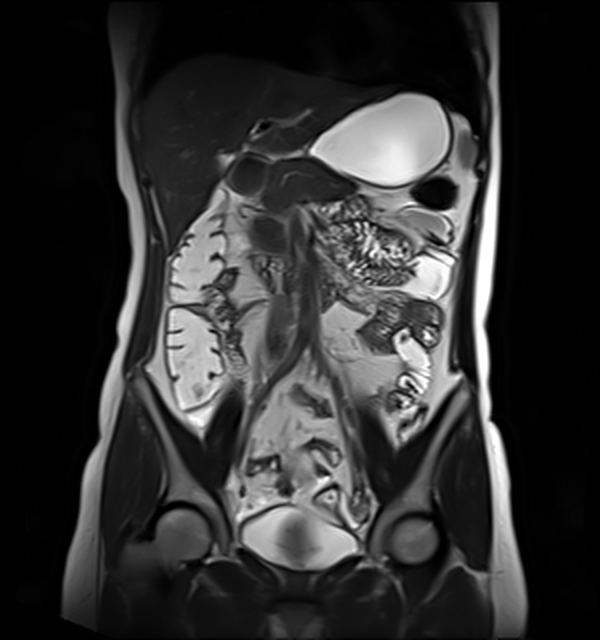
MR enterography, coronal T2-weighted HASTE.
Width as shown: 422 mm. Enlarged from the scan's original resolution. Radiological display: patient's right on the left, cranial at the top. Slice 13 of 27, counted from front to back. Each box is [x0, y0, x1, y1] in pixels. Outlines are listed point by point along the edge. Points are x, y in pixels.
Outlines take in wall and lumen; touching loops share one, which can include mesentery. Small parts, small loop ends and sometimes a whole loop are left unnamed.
Seen on this image: the stomach on both sides of the midline, the duodenum, the small intestine (jejunum and ileum) on both sides of the midline, the ascending colon to the right of the midline, the transverse colon to the left of the midline, the descending colon to the left of the midline and the sigmoid colon.
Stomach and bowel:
- Stomach: box [224, 152, 269, 197]; box [306, 90, 453, 189]
- Duodenum: outline 254,252 281,256 295,264 293,271 281,278 275,293 268,291 252,267 250,254
- Small intestine (jejunum and ileum): outline 230,266 239,270 237,281 227,294 231,303 236,308 243,308 250,302 257,302 235,324 241,332 241,349 247,360 243,371 236,371 222,353 220,332 204,309 210,288; outline 310,438 327,438 341,452 331,474 331,483 322,485 313,495 294,493 291,497 278,499 263,511 242,515 240,490 246,481 244,468 248,458 277,454 286,470 311,472 314,467 312,454 304,447; outline 296,384 301,386 312,398 327,400 331,408 331,415 329,417 316,417 309,405 298,403 292,397 292,388; outline 354,194 369,198 374,222 403,232 415,246 415,255 407,262 407,275 401,289 420,300 435,300 445,316 441,339 431,350 429,389 419,398 415,406 417,413 403,421 395,413 388,413 374,397 381,392 383,398 396,387 396,378 404,371 402,360 395,353 376,355 362,345 356,330 370,319 369,315 350,309 343,301 334,301 327,309 322,309 320,288 329,286 332,280 346,286 348,282 342,270 318,243 316,210 320,204, minus the area inside outline 354,288 367,290 371,299 350,299 348,296
- Ascending colon: box [162, 188, 231, 411]
- Transverse colon: outline 438,174 453,178 459,188 455,205 443,212 453,224 453,239 447,251 455,258 455,265 445,295 439,299 420,299 404,291 402,286 410,260 426,240 404,231 394,214 402,206 414,203 410,192 416,184
- Descending colon: outline 418,404 427,406 427,413 421,420 421,423 417,427 414,427 413,431 410,433 409,431 406,431 404,424 409,424 414,421 414,418 418,413 418,408 416,407
- Sigmoid colon: outline 332,482 343,490 345,511 353,518 357,529 350,529 340,517 339,497 335,503 327,505 314,499 314,494 322,486